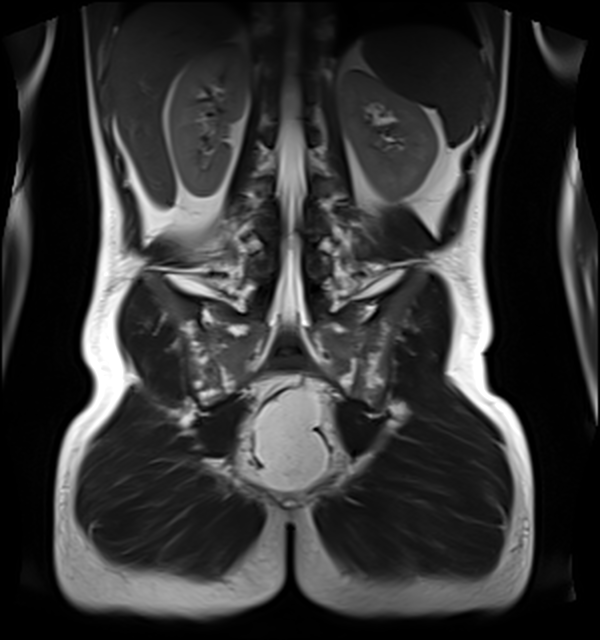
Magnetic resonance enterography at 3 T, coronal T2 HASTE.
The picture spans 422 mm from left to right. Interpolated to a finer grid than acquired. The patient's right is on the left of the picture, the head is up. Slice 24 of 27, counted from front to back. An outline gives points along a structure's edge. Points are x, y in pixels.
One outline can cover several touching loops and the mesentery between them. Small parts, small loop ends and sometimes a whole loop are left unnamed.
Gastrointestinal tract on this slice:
- Rectum: outline 300,382 313,388 325,402 321,429 331,446 331,463 325,477 309,491 280,493 262,485 254,475 256,462 252,457 250,426 266,398